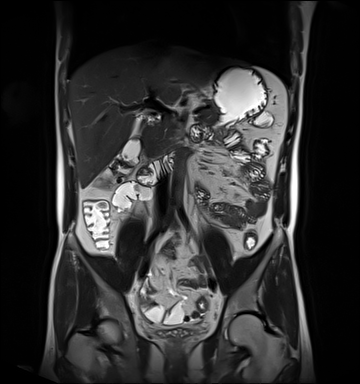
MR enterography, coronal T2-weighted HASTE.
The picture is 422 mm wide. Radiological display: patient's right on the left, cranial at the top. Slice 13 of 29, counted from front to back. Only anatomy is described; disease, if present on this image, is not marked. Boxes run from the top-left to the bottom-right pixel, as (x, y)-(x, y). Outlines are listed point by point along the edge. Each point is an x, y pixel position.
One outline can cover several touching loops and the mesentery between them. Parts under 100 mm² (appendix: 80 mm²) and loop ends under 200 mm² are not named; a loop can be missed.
Seen on this image: the stomach on the patient's left, the duodenum on both sides of the midline, the small bowel on both sides of the midline, the ascending colon on the patient's right, the transverse colon on both sides of the midline, the descending colon on the patient's left and the sigmoid colon.
The stomach lies at box (212, 66)-(268, 126).
The duodenum lies in 2 separate regions: outline (198, 122) (206, 125) (207, 127) (204, 130) (203, 139) (191, 146) (191, 153) (185, 159) (178, 162) (173, 170) (164, 175) (155, 185) (146, 186) (136, 181) (135, 176) (142, 166) (183, 145) (186, 142) (186, 134) (190, 126); box (140, 114)-(160, 126).
The small bowel appears in 5 parts: box (111, 180)-(154, 212); outline (148, 275) (150, 284) (155, 289) (155, 292) (151, 297) (157, 303) (168, 309) (181, 299) (181, 295) (186, 295) (187, 298) (184, 303) (184, 310) (187, 315) (190, 315) (192, 312) (197, 310) (196, 305) (198, 307) (202, 300) (204, 302) (205, 311) (201, 318) (177, 325) (164, 325) (161, 323) (150, 322) (140, 312) (138, 299) (139, 288) (144, 278); box (176, 276)-(206, 288); box (187, 255)-(209, 273); outline (208, 126) (213, 129) (232, 126) (241, 133) (242, 142) (250, 151) (261, 155) (268, 154) (264, 157) (264, 165) (266, 176) (271, 184) (271, 191) (265, 213) (258, 218) (255, 223) (247, 224) (241, 230) (223, 227) (207, 211) (199, 208) (194, 201) (194, 186) (197, 183) (209, 192) (209, 200) (212, 203) (225, 202) (243, 206) (247, 199) (254, 198) (248, 190) (247, 184) (239, 177) (239, 164) (229, 156) (228, 151) (221, 145) (211, 144) (204, 140) (204, 133).
The ascending colon lies in 2 separate regions: box (81, 199)-(110, 251); outline (114, 160) (123, 167) (132, 167) (132, 172) (124, 181) (119, 182) (108, 189) (94, 186) (93, 182).
Transverse colon, 3 separate parts: box (115, 138)-(141, 167); outline (263, 111) (267, 111) (271, 114) (269, 119) (270, 126) (256, 127) (248, 122) (249, 119) (253, 118); box (252, 138)-(269, 154).
The descending colon lies at box (243, 229)-(257, 250).
The sigmoid colon lies at box (159, 233)-(180, 259).